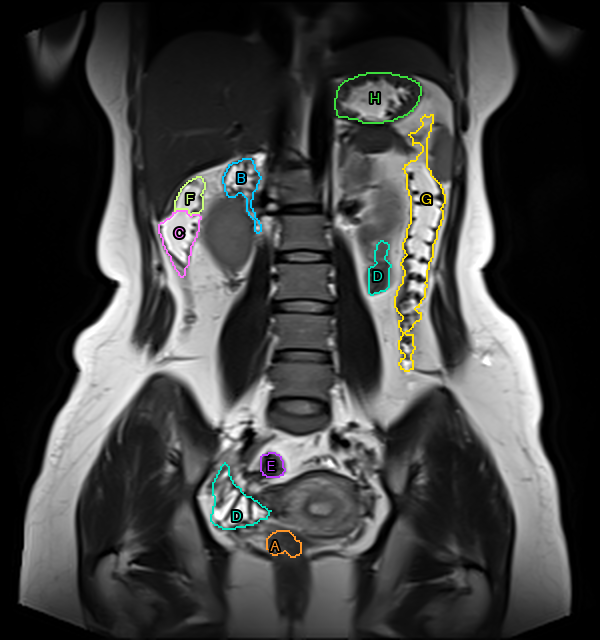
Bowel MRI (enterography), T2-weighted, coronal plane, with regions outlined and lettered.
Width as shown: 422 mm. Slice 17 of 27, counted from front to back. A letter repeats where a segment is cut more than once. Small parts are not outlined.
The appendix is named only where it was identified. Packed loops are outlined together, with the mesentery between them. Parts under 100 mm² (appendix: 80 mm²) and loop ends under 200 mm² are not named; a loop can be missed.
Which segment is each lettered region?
A: rectum
B: duodenum
C: ascending colon
D: small intestine
E: sigmoid colon
F: transverse colon
G: descending colon
H: stomach